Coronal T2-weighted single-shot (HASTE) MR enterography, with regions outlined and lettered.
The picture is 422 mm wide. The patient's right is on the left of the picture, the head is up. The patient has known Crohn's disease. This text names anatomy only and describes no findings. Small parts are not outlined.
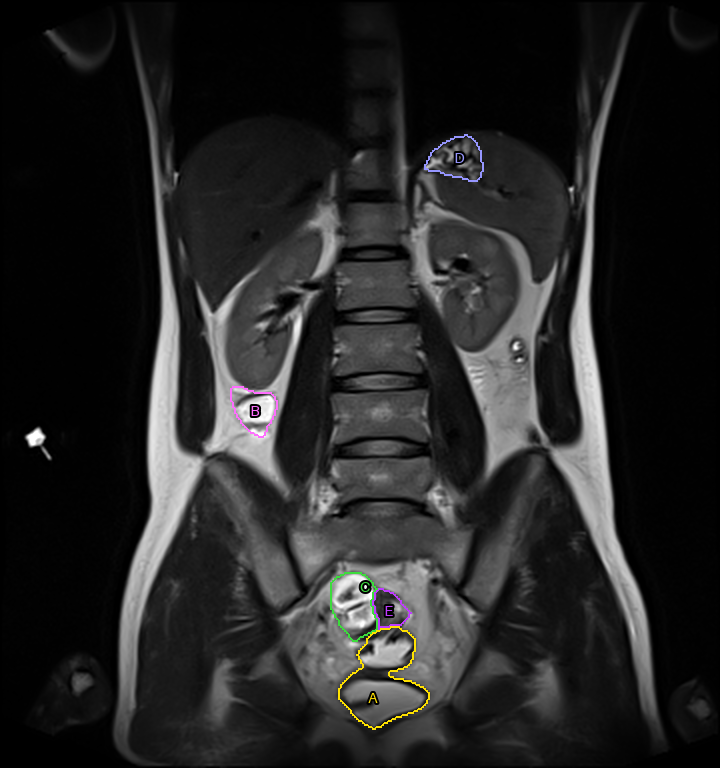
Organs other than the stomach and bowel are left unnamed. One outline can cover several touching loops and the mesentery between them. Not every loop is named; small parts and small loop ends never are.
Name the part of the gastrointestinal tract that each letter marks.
A: rectum
B: ascending colon
C: small bowel
D: stomach
E: sigmoid colon